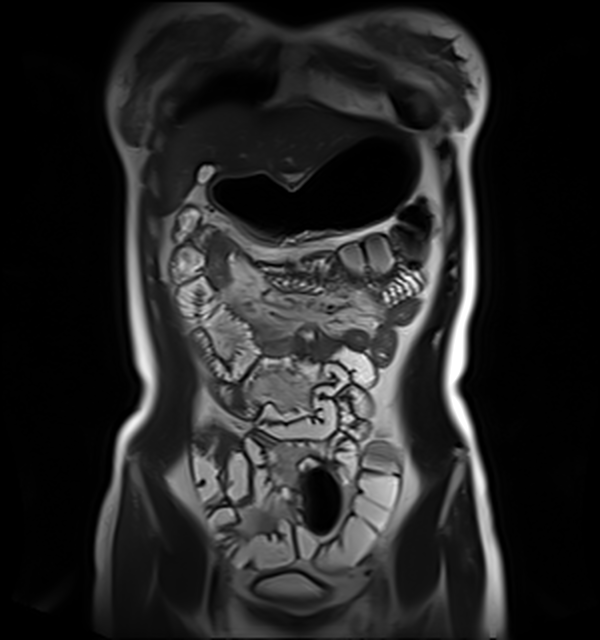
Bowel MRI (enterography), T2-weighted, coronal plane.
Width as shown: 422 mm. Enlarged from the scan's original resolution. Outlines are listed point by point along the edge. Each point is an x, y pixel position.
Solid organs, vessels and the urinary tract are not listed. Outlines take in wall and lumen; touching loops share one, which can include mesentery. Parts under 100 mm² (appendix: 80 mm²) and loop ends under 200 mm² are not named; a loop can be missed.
The stomach is seen at outline 370,128 409,130 421,160 415,191 381,223 323,239 264,245 240,235 232,220 206,197 210,178 220,170 277,168 295,180 307,174 316,162 333,154 348,138.
The small intestine (jejunum and ileum) lies in 2 separate regions: outline 220,234 229,234 245,255 238,255 235,251 227,254 231,281 225,287 215,288 217,297 234,314 251,324 253,337 261,351 274,358 292,353 290,346 296,341 296,332 306,324 317,326 323,332 322,338 343,338 348,328 359,328 367,334 369,344 384,317 384,306 370,297 364,284 370,280 383,280 400,266 419,268 427,280 419,294 419,313 409,325 395,328 395,357 379,372 377,383 369,390 373,400 373,413 369,418 371,433 359,444 357,467 343,493 336,474 325,463 302,457 308,453 307,449 285,441 273,446 273,479 278,484 299,486 299,521 310,534 323,536 311,559 298,559 275,571 234,569 220,555 206,525 206,514 221,508 228,499 222,472 228,463 228,454 236,445 236,436 243,436 252,424 228,413 210,395 208,384 214,376 200,359 190,339 190,326 176,307 176,286 168,275 168,260 178,242 191,242 201,248 204,242 209,244, not counting the area inside outline 212,320 229,322 239,332 239,339 227,357 218,353 214,338 206,327, outline 274,368 283,368 294,376 303,376 313,382 307,407 284,411 273,401 258,401 248,395 248,388 258,374 and outline 244,506 257,506 262,510 281,508 285,513 273,522 271,529 258,531 253,535 242,535 238,531 242,521 238,508; outline 342,270 347,270 359,280 359,287 349,295 304,297 297,293 276,291 262,279 262,276 270,274 291,274 302,278 331,280.
The cecum lies at outline 208,418 219,420 235,438 235,445 227,454 227,463 221,472 225,499 211,509 202,507 194,497 186,463 196,428.
Transverse colon, 2 separate parts: outline 186,204 197,206 201,210 203,221 213,224 219,230 219,235 209,243 204,241 201,245 194,245 191,241 174,241 174,218; outline 416,196 427,198 433,214 429,251 421,267 400,265 391,275 370,279 358,289 360,280 347,269 338,271 331,279 291,273 262,275 246,259 247,254 256,260 297,260 316,250 333,250 368,232 385,232 394,223 396,210.
The descending colon lies at outline 378,430 387,430 391,434 389,441 397,446 405,466 401,499 387,529 379,535 363,517 350,511 358,454 374,439.
Sigmoid colon: outline 300,458 327,466 335,474 343,496 343,517 348,512 357,514 379,536 371,555 361,565 348,569 345,573 320,573 310,561 318,546 336,535 344,518 329,533 323,535 310,533 302,525 302,492 296,469 296,462.